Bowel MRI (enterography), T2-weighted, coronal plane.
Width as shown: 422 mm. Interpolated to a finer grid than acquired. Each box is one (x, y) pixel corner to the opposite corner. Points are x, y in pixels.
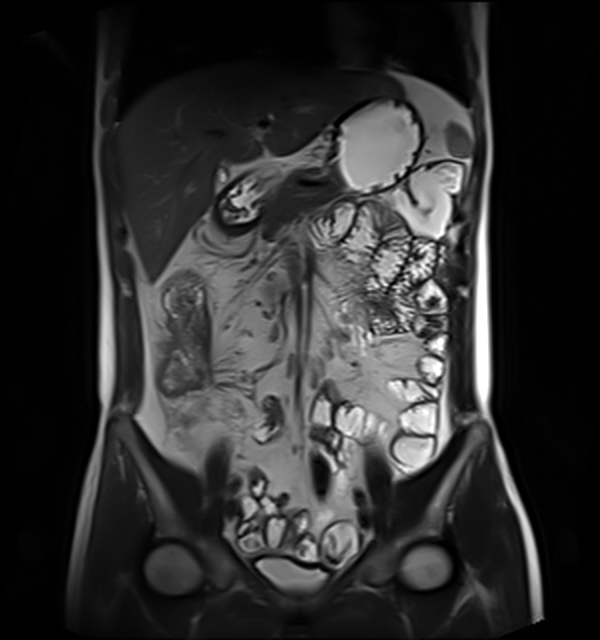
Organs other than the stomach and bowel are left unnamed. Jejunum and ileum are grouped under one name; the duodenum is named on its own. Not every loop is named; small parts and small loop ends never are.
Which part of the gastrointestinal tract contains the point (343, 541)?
Sigmoid colon.
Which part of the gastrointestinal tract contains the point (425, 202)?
Transverse colon.
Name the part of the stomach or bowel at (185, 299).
Ascending colon.
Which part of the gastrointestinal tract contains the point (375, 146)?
Stomach.
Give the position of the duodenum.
Box (266, 280) to (283, 301).
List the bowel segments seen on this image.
This slice shows the stomach on both sides, the duodenum, the small bowel on both sides, the cecum on the right side, the ascending colon on the right side, the transverse colon on the left side and the sigmoid colon.